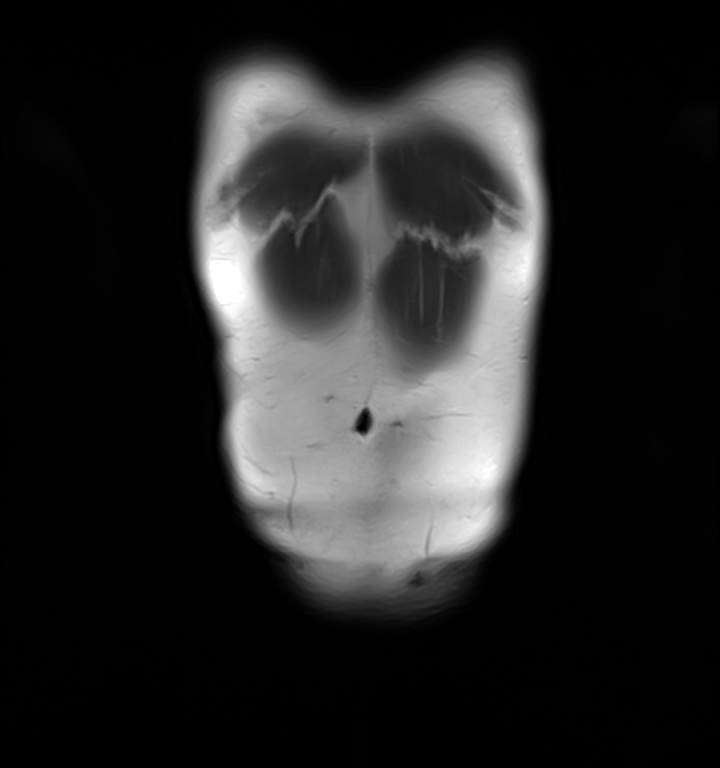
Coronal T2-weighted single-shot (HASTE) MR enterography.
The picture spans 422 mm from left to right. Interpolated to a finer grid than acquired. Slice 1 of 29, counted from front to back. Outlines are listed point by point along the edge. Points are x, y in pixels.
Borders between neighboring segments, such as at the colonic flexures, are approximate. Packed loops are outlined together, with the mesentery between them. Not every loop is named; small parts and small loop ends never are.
None of the segments from stomach to rectum is seen here.